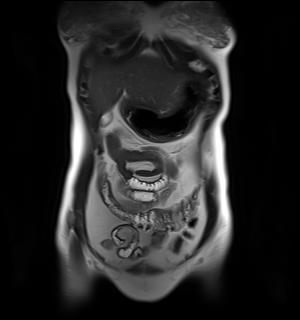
MR enterography, coronal T2-weighted HASTE: 7 images, anterior to posterior.
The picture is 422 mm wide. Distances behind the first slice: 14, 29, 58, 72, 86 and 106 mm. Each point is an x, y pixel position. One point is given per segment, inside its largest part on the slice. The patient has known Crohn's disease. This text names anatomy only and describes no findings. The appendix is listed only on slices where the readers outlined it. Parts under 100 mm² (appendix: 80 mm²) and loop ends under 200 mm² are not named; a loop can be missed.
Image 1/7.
Stomach (187, 105), small bowel (135, 182), transverse colon (173, 218), sigmoid colon (177, 246).
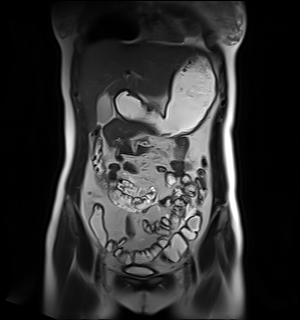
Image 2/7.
Stomach (193, 91), small bowel (171, 181), transverse colon (102, 178), sigmoid colon (178, 245).
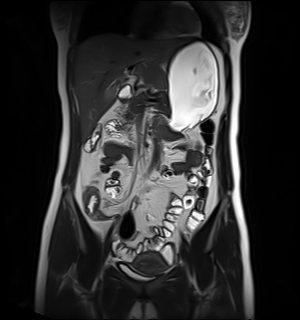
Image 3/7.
Stomach (193, 76), duodenum (125, 92), small bowel (177, 211), appendix (118, 216), cecum (90, 209), ascending colon (92, 142), transverse colon (207, 128), descending colon (207, 167), sigmoid colon (196, 216).
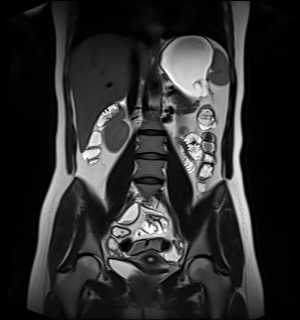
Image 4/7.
Stomach (185, 60), duodenum (111, 110), small bowel (198, 153), ascending colon (91, 154), transverse colon (208, 135), descending colon (209, 147), sigmoid colon (173, 254).
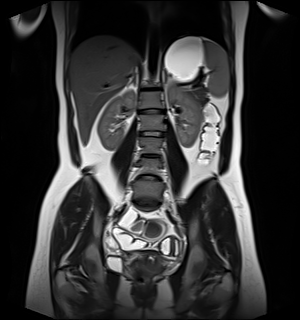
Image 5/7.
Stomach (183, 59), small bowel (111, 244), descending colon (210, 137), sigmoid colon (131, 221).
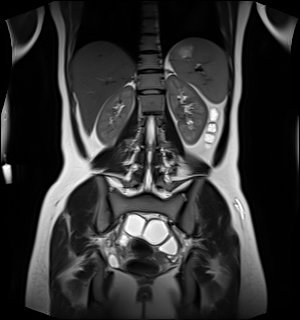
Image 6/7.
Stomach (186, 51), descending colon (210, 136), sigmoid colon (154, 231), rectum (141, 266).
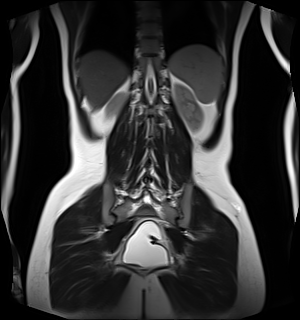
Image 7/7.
Sigmoid colon (152, 223), rectum (142, 249).
In order along the tract: stomach (images 1, 2, 3, 4, 5 and 6); duodenum (images 3 and 4); small bowel (images 1, 2, 3, 4 and 5); appendix (image 3); cecum (image 3); ascending colon (images 3 and 4); transverse colon (images 1, 2, 3 and 4); descending colon (images 3, 4, 5 and 6); sigmoid colon (images 1, 2, 3, 4, 5, 6 and 7); rectum (images 6 and 7).